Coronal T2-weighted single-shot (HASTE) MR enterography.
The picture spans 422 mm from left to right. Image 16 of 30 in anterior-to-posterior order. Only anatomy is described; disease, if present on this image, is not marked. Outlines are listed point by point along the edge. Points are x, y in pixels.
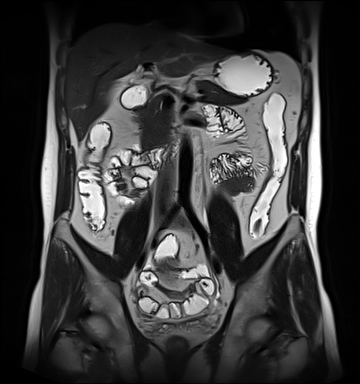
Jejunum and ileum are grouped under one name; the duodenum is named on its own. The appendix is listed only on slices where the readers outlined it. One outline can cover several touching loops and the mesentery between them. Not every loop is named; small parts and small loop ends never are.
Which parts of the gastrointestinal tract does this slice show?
This slice shows the stomach on the patient's left, the duodenum on both sides of the midline, the small bowel on both sides of the midline, the ascending colon on the patient's right, the transverse colon on the patient's right, the descending colon on the patient's left, the sigmoid colon and the rectum.
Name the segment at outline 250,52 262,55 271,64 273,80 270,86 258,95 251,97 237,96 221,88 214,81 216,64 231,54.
Stomach.
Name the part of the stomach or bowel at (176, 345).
Rectum.
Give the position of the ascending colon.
Outline 91,128 100,131 110,130 112,133 109,146 100,164 101,183 106,198 107,214 105,225 98,232 97,236 93,235 83,218 77,188 77,171 83,165 83,159 87,149 85,141.
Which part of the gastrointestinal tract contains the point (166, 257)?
Sigmoid colon.